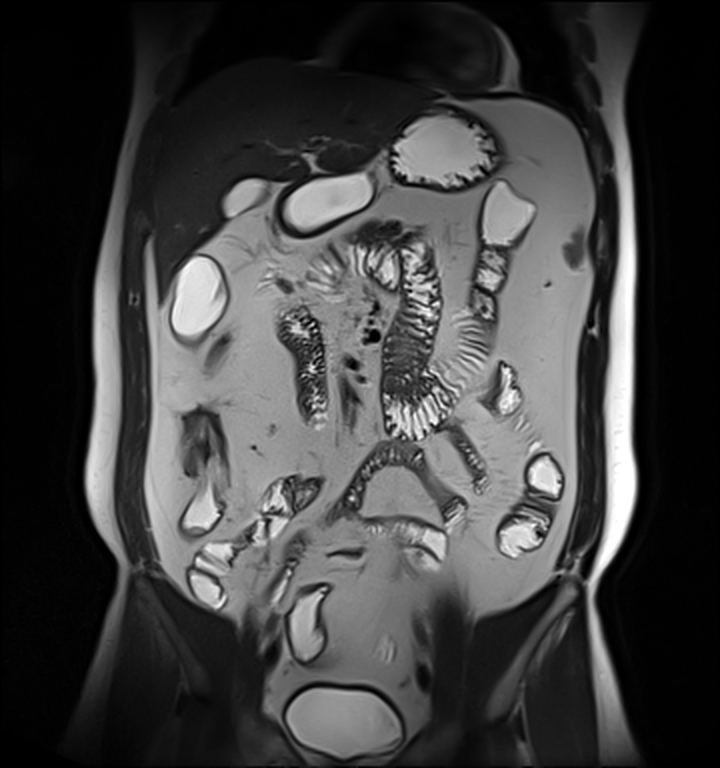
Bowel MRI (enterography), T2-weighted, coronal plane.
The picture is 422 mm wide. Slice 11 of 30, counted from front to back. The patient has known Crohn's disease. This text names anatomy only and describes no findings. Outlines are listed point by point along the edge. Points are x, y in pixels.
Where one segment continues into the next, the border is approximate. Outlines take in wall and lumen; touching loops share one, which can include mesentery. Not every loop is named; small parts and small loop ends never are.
The slice passes through the stomach on both sides of the midline, the jejunum/ileum on both sides of the midline, the cecum to the right of the midline, the ascending colon to the right of the midline, the transverse colon to the left of the midline, the descending colon to the left of the midline and the sigmoid colon.
Bowel segments:
- Stomach: outline 352,170 373,172 377,180 375,199 365,211 307,239 288,237 278,227 274,204 288,184 312,174; outline 440,106 457,106 477,114 491,124 505,148 505,165 467,191 442,193 400,185 386,167 388,146 398,132 418,114
- Jejunum/ileum: outline 202,408 219,414 223,420 229,491 219,500 225,508 225,515 211,535 205,539 186,539 178,531 180,510 194,486 204,477 208,453 208,446 194,423 196,412; outline 290,474 321,474 325,485 317,499 292,517 281,535 267,547 246,547 237,554 233,565 219,574 227,603 221,609 206,607 192,595 186,583 186,568 194,554 210,540 237,538 258,515 268,484; outline 268,260 271,260 278,268 283,268 293,276 293,279 289,282 291,286 289,291 282,289 279,285 260,285 258,283 266,269; outline 338,238 348,244 401,246 412,238 431,244 443,296 441,321 429,360 432,364 454,359 458,343 454,314 469,308 481,318 489,338 489,361 463,384 449,423 457,424 477,448 487,468 487,485 481,495 474,493 472,478 448,434 430,433 419,442 419,447 431,477 467,500 467,525 449,538 441,569 437,573 410,571 393,543 370,535 359,521 338,521 315,530 315,541 303,552 285,597 272,605 266,592 282,567 288,540 315,524 330,509 368,452 386,439 380,407 382,336 400,307 400,294 386,291 351,271 344,271 335,286 347,294 345,299 326,301 319,289 308,287 310,262 325,254, minus the area inside outline 388,466 403,466 419,478 439,512 441,525 417,515 364,517 360,513 368,482; outline 296,306 305,306 321,326 329,394 329,419 321,431 310,429 298,413 294,358 276,337 278,314
- Cecum: outline 186,412 193,414 193,431 207,446 205,457 199,460 199,471 193,477 186,475 180,467 182,446 178,424; outline 226,332 229,332 229,349 217,364 215,373 208,375 202,369 202,360 216,338
- Ascending colon: outline 192,252 211,252 219,258 229,280 229,301 207,337 193,347 184,347 172,335 170,304 178,283 176,268
- Transverse colon: outline 494,178 507,178 516,190 535,200 535,219 527,231 518,231 511,221 490,213 482,205 484,192
- Descending colon: outline 480,204 490,214 511,222 518,232 527,232 517,249 511,252 507,281 497,296 501,333 491,344 491,351 482,318 468,307 470,274 478,253; outline 500,352 515,370 531,423 543,440 545,451 559,462 563,478 563,493 551,527 533,549 526,549 513,559 500,555 496,526 524,495 526,446 518,445 508,424 494,419 476,399 485,396 496,383
- Sigmoid colon: outline 322,580 333,584 333,591 321,604 321,619 327,630 323,659 329,663 325,667 304,667 290,653 282,614 302,586